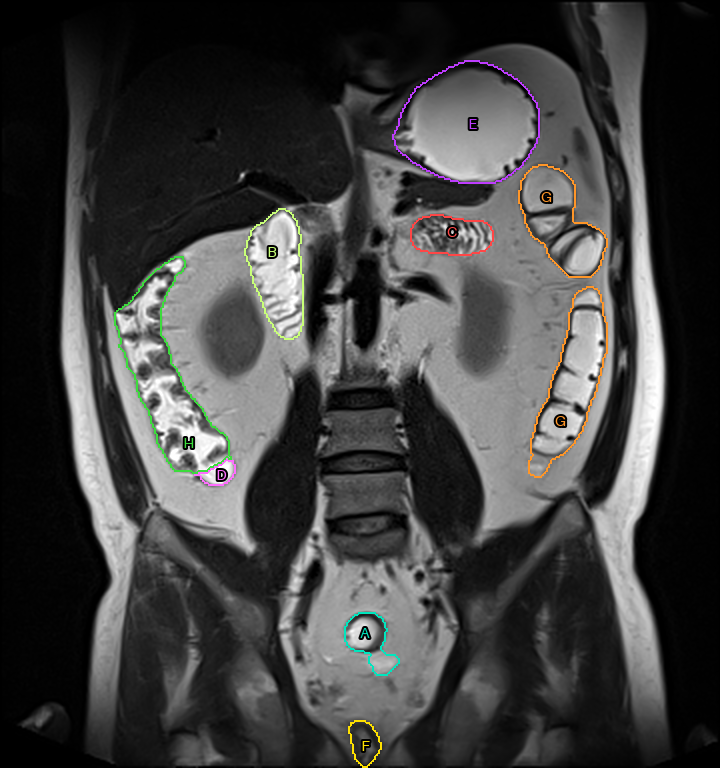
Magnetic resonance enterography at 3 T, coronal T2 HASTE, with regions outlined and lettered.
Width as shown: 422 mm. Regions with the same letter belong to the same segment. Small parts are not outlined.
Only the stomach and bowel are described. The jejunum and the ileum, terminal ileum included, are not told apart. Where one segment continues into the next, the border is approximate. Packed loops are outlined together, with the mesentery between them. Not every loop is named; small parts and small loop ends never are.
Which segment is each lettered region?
A: sigmoid colon
B: duodenum
C: jejunum/ileum
D: cecum
E: stomach
F: rectum
G: descending colon
H: ascending colon